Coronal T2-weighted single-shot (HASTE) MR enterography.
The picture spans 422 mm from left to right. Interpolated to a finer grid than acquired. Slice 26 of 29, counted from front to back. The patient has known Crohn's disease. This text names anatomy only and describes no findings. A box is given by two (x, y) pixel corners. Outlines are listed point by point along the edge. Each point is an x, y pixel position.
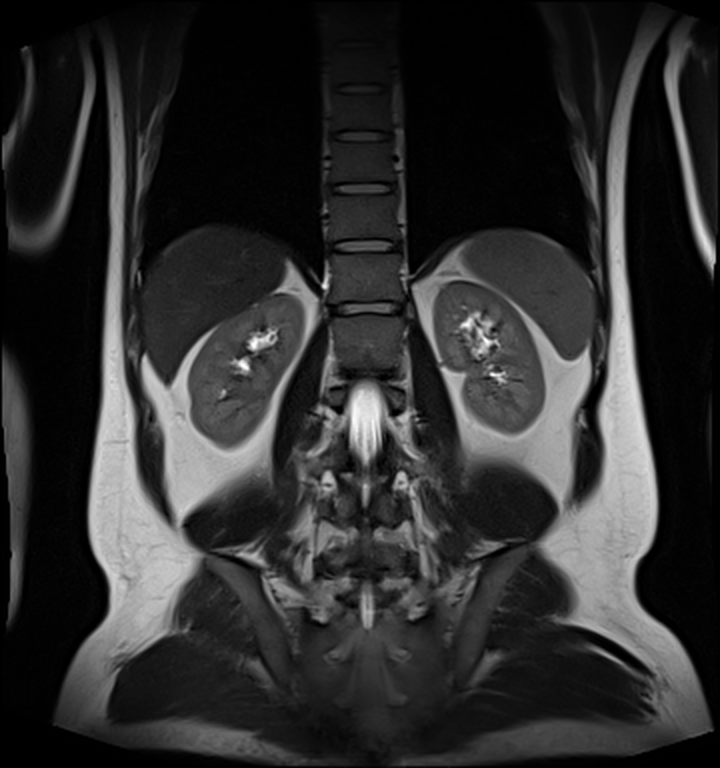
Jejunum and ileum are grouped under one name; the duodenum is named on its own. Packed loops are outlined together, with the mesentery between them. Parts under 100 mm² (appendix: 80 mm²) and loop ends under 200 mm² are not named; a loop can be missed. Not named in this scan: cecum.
None of the segments from stomach to rectum is seen here.